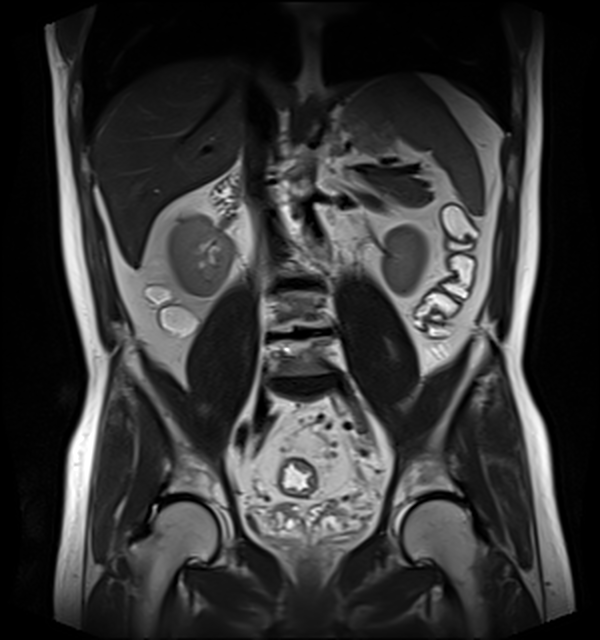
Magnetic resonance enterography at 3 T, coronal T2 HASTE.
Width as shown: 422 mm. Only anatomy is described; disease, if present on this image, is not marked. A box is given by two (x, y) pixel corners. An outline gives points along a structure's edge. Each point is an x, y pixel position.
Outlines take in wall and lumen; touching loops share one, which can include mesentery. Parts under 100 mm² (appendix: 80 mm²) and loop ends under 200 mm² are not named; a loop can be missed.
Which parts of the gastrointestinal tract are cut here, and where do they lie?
The stomach occupies box (350, 114)-(393, 153).
The duodenum lies at box (210, 172)-(241, 217).
The cecum lies at box (156, 302)-(199, 341).
Ascending colon: outline (148, 284) (163, 284) (173, 292) (173, 299) (160, 303) (155, 313) (142, 295) (144, 286).
The descending colon occupies outline (446, 202) (457, 202) (479, 228) (479, 239) (473, 250) (477, 271) (471, 295) (449, 322) (451, 335) (445, 341) (436, 341) (414, 327) (412, 310) (436, 282) (448, 275) (444, 263) (444, 232) (438, 221) (438, 210).
The sigmoid colon lies at box (276, 456)-(317, 499).
The rectum is seen at box (294, 558)-(319, 589).